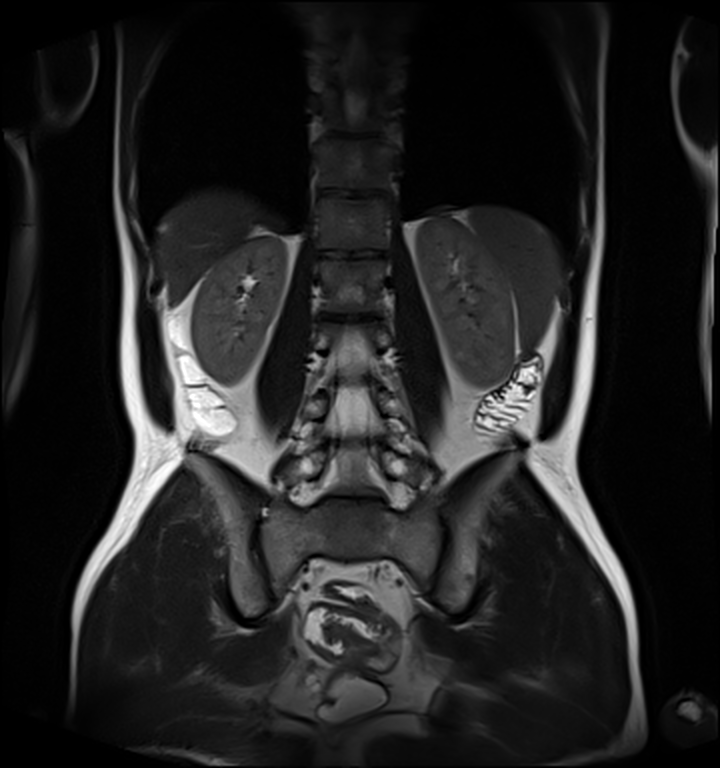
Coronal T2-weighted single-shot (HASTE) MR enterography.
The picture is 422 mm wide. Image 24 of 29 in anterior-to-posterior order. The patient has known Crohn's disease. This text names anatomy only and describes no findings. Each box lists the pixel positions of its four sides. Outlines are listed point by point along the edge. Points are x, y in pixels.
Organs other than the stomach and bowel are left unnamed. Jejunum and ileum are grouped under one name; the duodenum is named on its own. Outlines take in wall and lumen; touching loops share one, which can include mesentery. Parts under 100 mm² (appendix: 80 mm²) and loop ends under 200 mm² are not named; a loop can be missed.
Jejunum/ileum, 2 separate parts: outline (324, 580) (353, 582) (371, 588) (365, 597) (395, 622) (395, 625) (387, 621) (372, 623) (373, 635) (367, 640) (367, 645) (357, 650) (353, 661) (322, 657) (302, 635) (302, 620) (312, 604) (323, 602) (336, 608) (350, 607) (322, 593); outline (534, 354) (543, 356) (543, 371) (527, 413) (499, 433) (476, 433) (474, 418) (480, 398) (501, 386) (518, 364) (527, 362).
The ascending colon lies at outline (174, 316) (181, 320) (191, 353) (207, 376) (209, 385) (237, 418) (235, 431) (221, 439) (204, 435) (190, 413) (174, 350) (166, 333) (166, 324).
Sigmoid colon: box left=370, top=624, right=403, bottom=655.
Rectum: box left=314, top=648, right=397, bottom=725.